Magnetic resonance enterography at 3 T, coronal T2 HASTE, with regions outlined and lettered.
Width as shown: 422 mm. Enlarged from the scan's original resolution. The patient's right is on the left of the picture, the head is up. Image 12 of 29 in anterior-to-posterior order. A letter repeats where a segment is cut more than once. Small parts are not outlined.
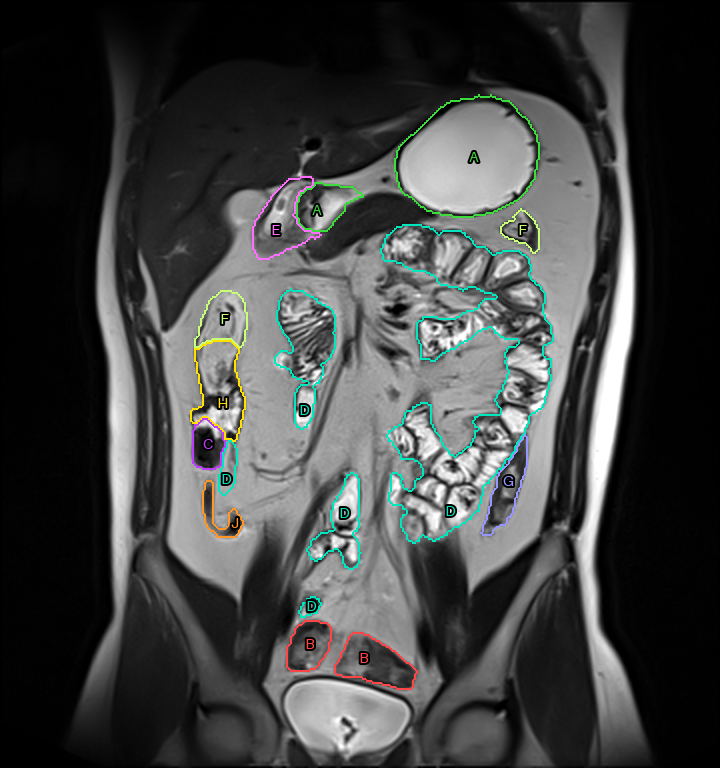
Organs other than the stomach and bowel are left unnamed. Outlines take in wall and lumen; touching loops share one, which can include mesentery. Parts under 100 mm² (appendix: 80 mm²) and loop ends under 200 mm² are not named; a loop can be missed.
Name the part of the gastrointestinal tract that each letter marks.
A: stomach
B: sigmoid colon
C: cecum
D: small intestine (jejunum and ileum)
E: duodenum
F: transverse colon
G: descending colon
H: ascending colon
J: appendix